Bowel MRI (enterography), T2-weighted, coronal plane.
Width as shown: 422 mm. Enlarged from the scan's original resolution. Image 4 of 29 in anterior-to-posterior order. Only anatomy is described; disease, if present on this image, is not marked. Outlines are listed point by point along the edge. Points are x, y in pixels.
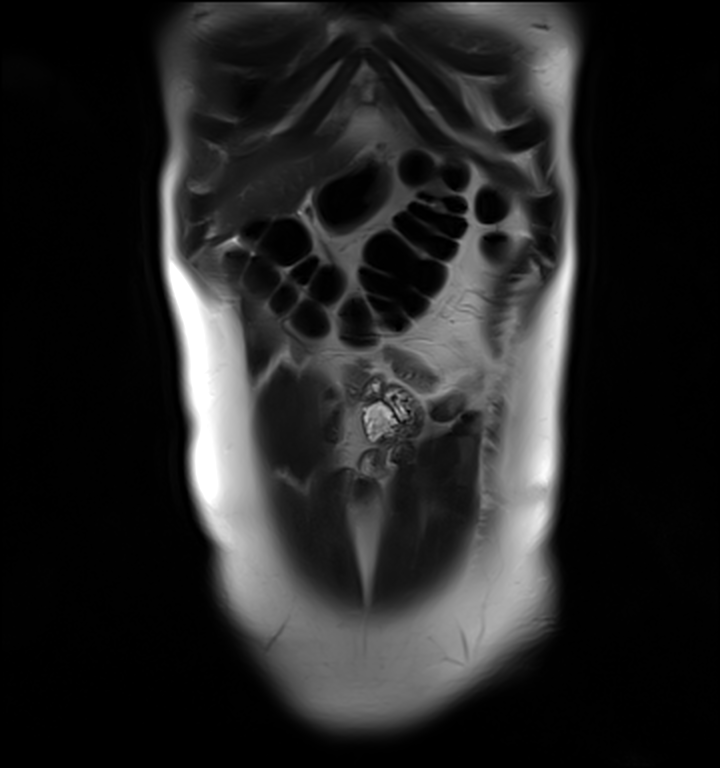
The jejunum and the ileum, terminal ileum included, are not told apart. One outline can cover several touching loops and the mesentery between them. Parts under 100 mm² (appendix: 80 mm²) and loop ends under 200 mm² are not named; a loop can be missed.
Seen on this image: the stomach, the small intestine and the transverse colon on both sides of the midline.
The stomach is seen at outline 364,158 387,168 391,178 389,197 373,217 351,233 330,235 316,219 312,194 324,180.
The small intestine lies in 2 separate regions: outline 386,348 411,356 433,374 435,383 429,391 415,392 423,408 423,423 411,440 409,451 393,469 362,475 356,464 360,454 372,444 362,431 360,404 346,393 346,372 350,366 365,362 372,372 393,380 382,355; outline 450,396 459,398 459,411 449,421 434,421 428,411 430,406.
The transverse colon lies in 4 separate regions: outline 286,216 295,216 307,226 311,253 322,264 337,266 345,276 341,297 325,308 329,333 319,339 304,337 290,323 289,313 274,313 265,297 250,291 244,272 226,259 230,250 246,247 240,237 246,222; outline 412,148 427,152 438,162 453,156 469,166 471,181 461,194 467,202 465,217 469,225 455,259 447,266 447,281 429,302 427,311 401,333 378,329 373,345 350,347 338,337 338,310 348,298 366,295 358,281 364,242 378,230 391,228 392,216 414,199 416,192 404,185 398,175 400,156; outline 482,186 497,188 509,202 507,217 497,225 482,225 474,217 474,196; outline 490,230 499,230 509,238 509,253 505,261 497,265 484,261 478,251 480,236.